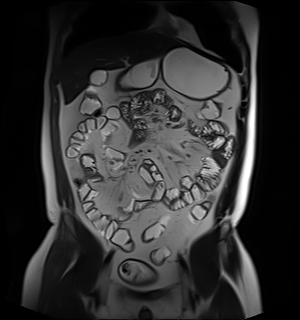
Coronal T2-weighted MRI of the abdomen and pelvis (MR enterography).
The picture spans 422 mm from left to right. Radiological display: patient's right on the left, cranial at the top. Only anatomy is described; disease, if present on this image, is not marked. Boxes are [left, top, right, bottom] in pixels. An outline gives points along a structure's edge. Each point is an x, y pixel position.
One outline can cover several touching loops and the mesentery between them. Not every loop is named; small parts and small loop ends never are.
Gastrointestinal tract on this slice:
- Stomach: box [115, 46, 230, 100]
- Small intestine: outline 156,88 161,88 166,92 172,99 173,103 180,109 181,116 178,121 171,121 167,117 167,110 162,105 152,104 151,109 147,113 140,116 146,122 147,136 142,142 132,148 128,146 132,130 122,118 120,118 118,120 119,124 117,128 111,133 109,143 106,146 126,154 122,165 117,169 113,169 114,166 110,163 110,158 105,151 106,147 100,144 103,139 98,130 92,131 81,146 79,155 84,153 92,154 95,158 96,168 103,177 102,181 88,182 89,185 98,192 98,195 93,199 93,201 94,206 102,214 109,215 112,219 116,219 119,215 118,207 127,206 131,199 134,197 131,194 132,189 136,192 137,195 142,197 152,194 155,185 147,185 138,173 138,168 145,158 151,159 157,166 163,176 163,181 167,189 173,187 179,188 179,181 183,176 187,175 193,179 198,174 202,167 201,158 209,156 211,150 200,138 194,136 190,132 190,121 200,127 210,120 222,122 228,129 228,134 234,138 233,152 219,175 219,184 214,189 207,192 202,199 195,200 192,203 177,210 171,210 162,201 157,201 139,211 133,211 128,219 119,223 119,227 110,238 110,241 101,235 93,226 81,207 74,180 79,179 83,181 85,179 83,169 75,157 69,158 66,156 65,149 68,145 71,134 77,129 79,122 90,117 104,115 108,107 118,106 122,101 129,101 132,96 139,92 153,90
- Transverse colon: box [78, 85, 102, 116]; box [194, 99, 222, 120]
- Sigmoid colon: box [110, 228, 134, 252]; outline 168,212 170,212 171,214 160,235 149,242 143,242 141,240 142,232 150,225 157,222 157,219 161,215; box [149, 246, 171, 265]; box [189, 201, 212, 221]